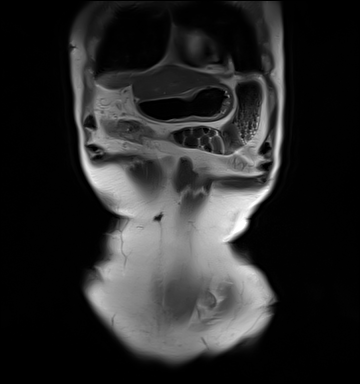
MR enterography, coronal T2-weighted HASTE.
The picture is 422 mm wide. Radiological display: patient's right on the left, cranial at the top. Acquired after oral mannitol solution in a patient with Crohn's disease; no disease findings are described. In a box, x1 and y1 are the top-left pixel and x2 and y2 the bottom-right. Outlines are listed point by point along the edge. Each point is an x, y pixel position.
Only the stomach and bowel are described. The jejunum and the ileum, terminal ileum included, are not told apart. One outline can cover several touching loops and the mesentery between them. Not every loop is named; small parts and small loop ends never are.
Seen on this image: the stomach on both sides of the midline and the transverse colon on both sides of the midline.
The stomach is seen at box x1=137 y1=84 x2=232 y2=122.
The transverse colon is seen at outline 249,78 259,82 263,91 259,121 251,140 243,147 239,147 228,154 220,155 211,151 181,147 167,140 151,138 146,138 143,144 124,141 109,135 102,125 102,121 106,119 115,119 118,121 121,119 138,120 144,126 151,128 157,135 163,136 168,136 172,131 190,126 208,126 218,130 218,128 223,126 235,112 237,98 235,96 234,85 237,81.